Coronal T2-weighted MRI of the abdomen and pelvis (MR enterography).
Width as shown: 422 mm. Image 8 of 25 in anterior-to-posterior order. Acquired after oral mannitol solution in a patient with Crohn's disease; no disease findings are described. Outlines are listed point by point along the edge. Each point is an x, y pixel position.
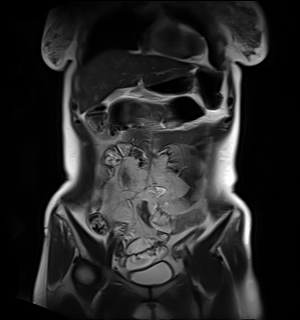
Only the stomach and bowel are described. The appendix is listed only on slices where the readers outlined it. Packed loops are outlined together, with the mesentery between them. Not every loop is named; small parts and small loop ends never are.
Seen on this image: the stomach, the small intestine on both sides of the midline, the transverse colon on both sides of the midline and the sigmoid colon on the patient's left.
The stomach is seen at outline (186, 73) (194, 74) (194, 84) (191, 91) (189, 92) (175, 95) (164, 95) (149, 90) (145, 87) (146, 85) (148, 86) (166, 81).
The small intestine lies in 5 separate regions: outline (97, 200) (100, 200) (101, 202) (98, 212) (106, 220) (108, 225) (107, 232) (104, 234) (99, 234) (89, 228) (86, 222) (88, 209); outline (201, 124) (204, 124) (207, 130) (207, 134) (201, 142) (197, 144) (179, 144) (180, 146) (192, 148) (198, 154) (199, 168) (202, 179) (202, 186) (197, 200) (185, 209) (174, 211) (173, 208) (168, 203) (169, 200) (183, 196) (189, 186) (185, 181) (166, 167) (168, 156) (165, 153) (152, 156) (148, 165) (143, 168) (138, 166) (137, 161) (133, 156) (127, 155) (122, 158) (119, 164) (114, 167) (114, 174) (111, 177) (104, 172) (105, 167) (102, 163) (104, 151) (109, 146) (114, 145) (119, 141) (123, 141) (125, 135) (130, 130) (138, 129) (141, 126) (143, 126) (153, 134) (166, 131) (186, 131); outline (143, 201) (146, 202) (147, 209) (151, 214) (155, 203) (158, 205) (159, 210) (175, 215) (180, 215) (190, 209) (200, 208) (206, 214) (206, 220) (197, 226) (171, 234) (165, 243) (168, 250) (163, 257) (145, 266) (129, 269) (120, 267) (119, 260) (115, 255) (120, 241) (120, 237) (113, 231) (116, 223) (126, 223) (126, 232) (132, 232) (135, 237) (156, 236) (157, 229) (148, 226) (139, 215) (138, 209) (143, 208); outline (123, 167) (126, 169) (126, 171) (130, 174) (131, 177) (131, 182) (127, 186) (124, 186) (122, 184) (123, 181) (121, 178) (121, 169); outline (155, 185) (162, 186) (165, 189) (165, 193) (163, 195) (161, 194) (158, 196) (153, 190) (153, 187).
The transverse colon occupies outline (200, 66) (207, 67) (211, 70) (221, 73) (222, 75) (220, 87) (222, 100) (217, 109) (212, 110) (206, 108) (204, 115) (173, 128) (162, 128) (159, 123) (152, 119) (141, 117) (138, 119) (139, 124) (135, 127) (119, 130) (114, 137) (106, 139) (95, 133) (87, 124) (85, 116) (90, 110) (99, 104) (104, 104) (106, 106) (105, 111) (107, 112) (112, 103) (123, 98) (132, 98) (143, 103) (163, 106) (172, 98) (189, 96) (203, 106) (201, 98) (196, 92) (195, 81) (195, 72).
The sigmoid colon occupies outline (198, 226) (202, 226) (205, 229) (205, 232) (194, 242) (188, 245) (182, 251) (180, 257) (174, 259) (172, 256) (173, 245) (182, 237) (189, 234).